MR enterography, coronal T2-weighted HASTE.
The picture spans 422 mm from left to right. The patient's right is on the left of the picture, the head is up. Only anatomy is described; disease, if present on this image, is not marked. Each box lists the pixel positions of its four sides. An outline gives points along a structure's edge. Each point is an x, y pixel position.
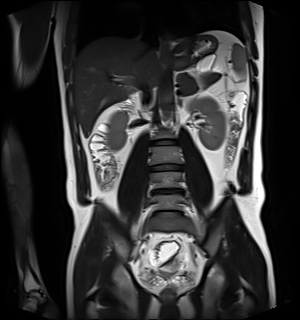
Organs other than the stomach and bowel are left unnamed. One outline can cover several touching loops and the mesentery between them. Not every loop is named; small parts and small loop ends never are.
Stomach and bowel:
- Stomach: box left=188, top=35, right=218, bottom=62
- Duodenum: outline (128, 99) (130, 99) (135, 103) (133, 114) (132, 114) (132, 113) (127, 109) (121, 109) (120, 108) (125, 101)
- Cecum: box left=95, top=169, right=119, bottom=191
- Ascending colon: box left=88, top=133, right=116, bottom=170
- Transverse colon: outline (214, 53) (217, 55) (217, 58) (214, 63) (220, 68) (221, 71) (203, 71) (199, 69) (196, 63) (200, 59)
- Descending colon: outline (237, 90) (246, 93) (247, 97) (245, 99) (246, 104) (243, 110) (243, 125) (238, 137) (234, 160) (229, 168) (226, 168) (224, 151) (226, 143) (229, 140) (229, 130) (231, 126) (229, 123) (231, 118) (229, 116) (229, 104) (227, 102) (227, 98) (230, 96) (230, 93)
- Sigmoid colon: box left=149, top=240, right=180, bottom=266
- Rectum: box left=161, top=265, right=173, bottom=272